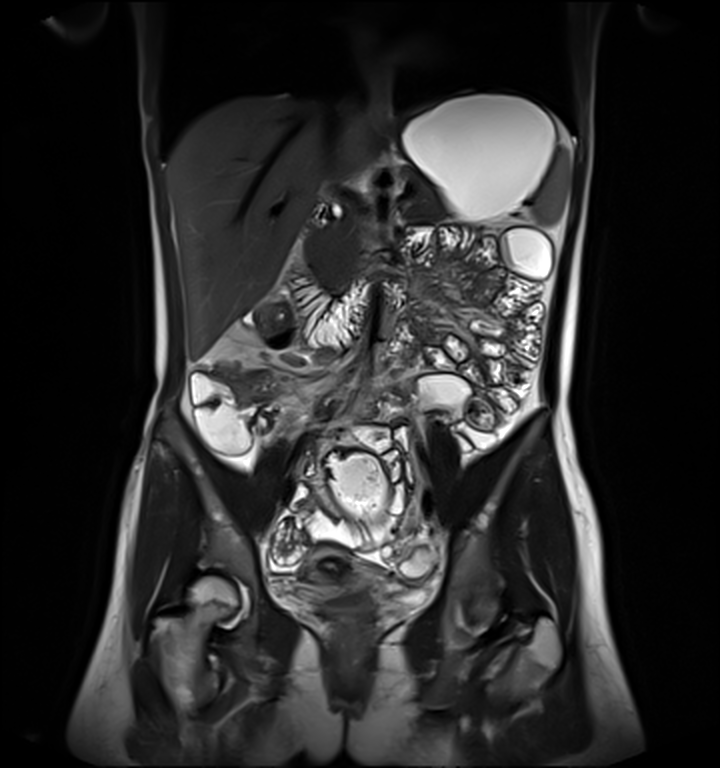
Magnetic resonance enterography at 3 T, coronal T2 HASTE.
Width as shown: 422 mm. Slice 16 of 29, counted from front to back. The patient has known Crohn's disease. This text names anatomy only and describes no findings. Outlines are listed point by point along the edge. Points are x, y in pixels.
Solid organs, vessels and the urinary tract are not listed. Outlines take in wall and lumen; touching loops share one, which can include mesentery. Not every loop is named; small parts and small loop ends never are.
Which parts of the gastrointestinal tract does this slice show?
Seen on this image: the stomach on the patient's left, the duodenum on both sides of the midline, the small intestine (jejunum and ileum) on both sides of the midline, the cecum on the patient's right, the ascending colon on the patient's right, the descending colon on the patient's left and the sigmoid colon.
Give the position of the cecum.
Outline 192,408 204,416 215,416 220,412 249,412 257,408 251,422 251,453 245,459 224,457 196,427.
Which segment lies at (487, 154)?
Stomach.
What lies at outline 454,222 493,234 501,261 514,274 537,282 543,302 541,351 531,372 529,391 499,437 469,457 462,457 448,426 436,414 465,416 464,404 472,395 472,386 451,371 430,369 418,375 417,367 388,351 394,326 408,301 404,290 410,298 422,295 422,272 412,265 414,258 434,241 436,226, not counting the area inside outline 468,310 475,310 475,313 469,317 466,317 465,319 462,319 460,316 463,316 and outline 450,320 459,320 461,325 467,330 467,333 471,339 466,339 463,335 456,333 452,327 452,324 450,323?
Small intestine (jejunum and ileum).
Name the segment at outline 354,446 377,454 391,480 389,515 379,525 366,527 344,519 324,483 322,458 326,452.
Sigmoid colon.